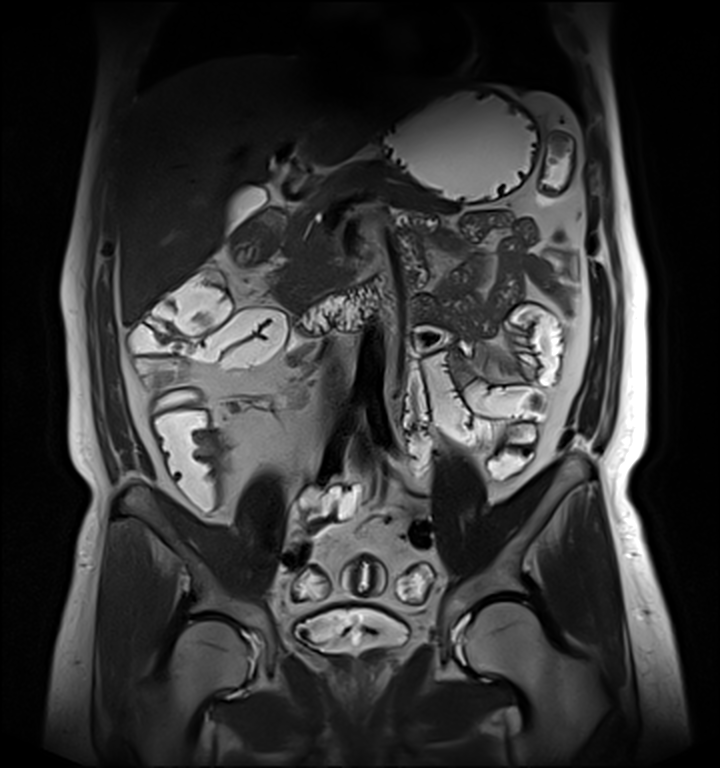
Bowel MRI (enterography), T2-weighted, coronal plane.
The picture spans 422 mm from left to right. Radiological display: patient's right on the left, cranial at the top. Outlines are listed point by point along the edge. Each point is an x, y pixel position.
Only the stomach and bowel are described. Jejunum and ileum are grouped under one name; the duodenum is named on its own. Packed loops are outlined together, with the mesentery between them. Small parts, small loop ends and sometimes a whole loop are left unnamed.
Seen on this image: the stomach on both sides of the midline, the duodenum on both sides of the midline, the small intestine on both sides of the midline, the cecum on the patient's right, the ascending colon on the patient's right, the transverse colon on both sides of the midline, the descending colon on the patient's left and the sigmoid colon on both sides of the midline.
Stomach and bowel:
- Stomach: outline 242,222 265,224 279,238 277,253 259,267 240,267 228,257 228,238; outline 454,86 505,90 535,116 541,134 535,169 505,199 475,205 448,203 408,179 380,149 382,134 396,120
- Duodenum: outline 272,204 285,208 291,214 291,221 283,239 276,237 265,223 240,221; outline 382,270 389,272 393,307 385,317 370,321 361,333 352,337 334,327 321,337 310,337 290,325 290,316 316,298; outline 396,228 411,228 423,236 429,279 419,291 404,291 404,270 394,235
- Small intestine: outline 252,304 281,306 289,314 290,330 310,338 323,336 325,349 317,363 308,365 310,350 305,343 278,355 265,367 239,373 224,373 209,363 184,357 188,351 186,342 199,342 238,308; outline 212,424 223,432 225,455 217,463 200,463 194,459 194,452 200,446 192,441 192,434 211,430; outline 336,480 365,482 367,499 361,513 353,519 326,525 311,542 313,559 287,577 278,575 276,556 282,543 282,518 292,496 302,486 329,488; outline 470,208 507,208 518,214 533,214 539,222 539,235 531,251 551,264 564,288 577,290 571,298 573,303 567,306 577,315 571,321 564,317 564,308 526,277 529,301 547,306 561,320 565,357 557,387 545,392 551,402 545,421 510,419 495,445 481,447 452,443 434,427 431,465 425,473 416,475 406,463 398,427 398,406 408,375 404,306 406,298 409,300 418,292 433,292 436,280 447,278 458,265 458,258 451,249 426,243 424,236 411,227 392,227 392,218 402,210 421,210 433,212 444,226 449,226, excluding the area inside outline 496,228 513,228 513,231 499,242 495,261 493,262 493,277 487,284 489,286 487,297 484,297 481,293 476,293 476,288 486,281 488,264 490,263 490,256 488,255 490,248 484,249 482,244
- Cecum: outline 174,434 189,434 191,441 199,446 193,452 196,462 219,462 221,466 225,503 215,517 196,509 168,477 156,444
- Ascending colon: outline 136,316 164,344 168,340 183,340 187,344 183,367 189,383 207,394 207,407 213,416 209,429 174,433 159,443 152,439 146,411 148,398 126,345
- Transverse colon: outline 208,264 219,264 231,278 231,315 195,343 183,339 168,339 164,343 147,323 140,321 140,314 148,304; outline 556,126 577,138 577,165 565,195 546,209 540,205 532,184 540,171 544,132
- Descending colon: outline 546,248 577,248 581,277 572,279 560,275 544,253
- Sigmoid colon: outline 308,562 321,564 327,570 333,582 333,593 315,601 292,603 288,585 290,576; outline 364,550 373,552 387,566 387,589 379,597 348,597 340,591 338,570 346,560; outline 420,558 431,560 435,566 435,591 425,605 414,607 394,597 392,584 410,562; outline 510,420 533,420 541,426 541,439 535,459 521,475 494,481 486,473 486,452 496,447